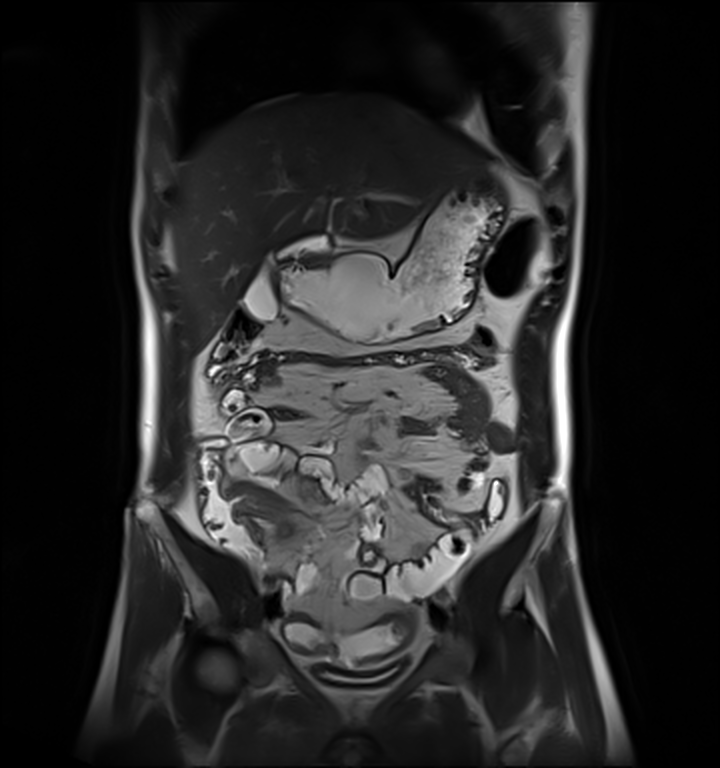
MR enterography, coronal T2-weighted HASTE.
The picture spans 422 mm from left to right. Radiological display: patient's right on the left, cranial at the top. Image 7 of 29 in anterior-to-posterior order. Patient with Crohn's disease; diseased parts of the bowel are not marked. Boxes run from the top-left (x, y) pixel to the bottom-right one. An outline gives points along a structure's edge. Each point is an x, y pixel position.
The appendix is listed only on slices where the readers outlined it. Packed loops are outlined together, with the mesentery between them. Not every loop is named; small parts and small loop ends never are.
Stomach: outline 482,174 495,178 505,188 509,200 507,217 479,264 477,299 457,323 389,345 360,345 288,309 274,295 274,252 288,240 325,230 331,234 336,252 369,250 383,254 395,264 406,253 422,218 436,200 452,186.
The jejunum/ileum appears in 3 parts: outline 256,400 262,406 289,406 305,412 305,419 280,421 275,426 273,437 282,444 305,452 310,444 333,438 335,451 331,459 340,482 353,480 370,462 379,462 387,470 391,487 383,498 385,533 379,547 390,560 399,562 415,556 444,530 467,530 475,540 467,563 437,593 411,606 415,633 393,655 346,667 327,657 302,655 282,639 280,624 290,612 303,612 328,630 351,632 384,614 401,610 402,606 387,597 352,601 344,593 344,580 360,569 360,564 348,555 360,527 355,505 326,503 308,493 312,489 309,483 290,475 271,490 291,506 291,513 283,516 286,522 295,524 289,535 280,533 275,517 248,515 247,523 236,517 234,500 226,499 226,490 238,480 247,480 250,474 232,457 224,424 249,410; outline 304,558 311,558 319,566 323,576 321,583 305,595 294,595 282,601 276,593 274,580 280,574 291,576; outline 426,362 455,362 460,370 471,372 491,396 491,417 511,426 517,436 515,449 492,455 485,483 465,495 456,491 456,482 470,454 459,441 443,427 435,435 405,437 398,435 396,429 398,418 404,414 435,418 451,414 458,405 439,383 420,373 420,364.
The cecum is seen at box (206, 520) to (257, 557).
The ascending colon occupies box (194, 434) to (235, 531).
The transverse colon lies in 2 separate regions: outline 262,262 271,268 273,295 279,302 279,313 253,342 250,354 267,348 272,352 297,350 332,358 353,358 386,350 455,346 470,337 476,324 483,324 493,330 499,342 499,361 483,371 464,371 455,361 426,361 403,367 332,367 319,363 282,365 273,368 279,383 268,381 254,385 247,392 249,401 245,407 233,417 222,417 218,413 218,400 234,380 223,385 206,383 204,364 232,310 258,275; box (482, 216) to (539, 299).
Descending colon: box (480, 478) to (511, 531).
The sigmoid colon occupies outline 416,472 441,478 443,489 437,497 450,512 479,510 479,523 485,532 483,537 474,539 467,529 444,529 418,515 416,506 400,491 402,484 409,482.